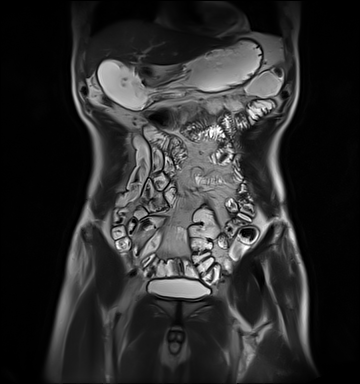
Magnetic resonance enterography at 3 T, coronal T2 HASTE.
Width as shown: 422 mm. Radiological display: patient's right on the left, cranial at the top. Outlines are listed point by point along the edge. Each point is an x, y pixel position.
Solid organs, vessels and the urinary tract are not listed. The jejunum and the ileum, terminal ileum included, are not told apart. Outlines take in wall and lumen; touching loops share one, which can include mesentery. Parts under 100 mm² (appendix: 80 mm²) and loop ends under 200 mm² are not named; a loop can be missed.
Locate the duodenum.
Outline 140,67 149,68 151,70 151,75 144,78 141,76 138,73 138,68.
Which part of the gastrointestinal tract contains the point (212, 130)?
Small intestine.
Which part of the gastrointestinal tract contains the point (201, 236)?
Sigmoid colon.
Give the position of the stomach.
Outline 242,37 252,38 261,45 263,50 262,63 258,71 242,86 226,91 204,93 194,90 182,95 168,95 142,110 133,111 122,108 107,97 97,82 94,73 95,64 100,58 115,57 137,68 137,73 148,85 156,86 162,83 182,62 193,58 212,47 228,45.
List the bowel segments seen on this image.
The slice passes through the stomach on both sides of the midline, the duodenum on the patient's right, the small intestine on both sides of the midline, the transverse colon on both sides of the midline and the sigmoid colon.